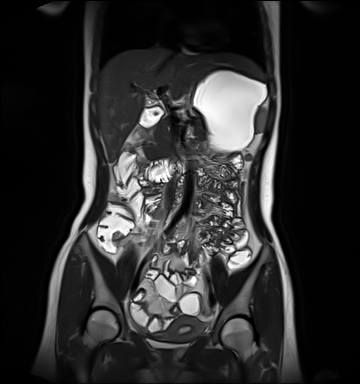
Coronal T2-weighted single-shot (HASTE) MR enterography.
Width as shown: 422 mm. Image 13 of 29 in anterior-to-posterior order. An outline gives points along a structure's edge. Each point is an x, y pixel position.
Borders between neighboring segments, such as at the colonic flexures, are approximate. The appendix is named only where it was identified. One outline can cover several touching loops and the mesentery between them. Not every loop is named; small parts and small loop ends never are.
Bowel segments:
- Stomach: outline (138, 127) (142, 128) (148, 133) (147, 138) (139, 142) (142, 145) (143, 155) (146, 158) (146, 161) (143, 164) (140, 164) (137, 161) (135, 145) (138, 142) (133, 137) (133, 133); outline (221, 66) (265, 82) (269, 88) (267, 97) (254, 118) (255, 133) (253, 139) (244, 150) (230, 154) (216, 152) (209, 147) (203, 120) (190, 102) (190, 91) (194, 84) (206, 74)
- Duodenum: outline (155, 105) (162, 107) (164, 114) (154, 126) (145, 129) (139, 125) (137, 121) (140, 111) (143, 108); outline (183, 154) (187, 157) (188, 163) (185, 166) (187, 171) (180, 174) (177, 173) (168, 182) (151, 182) (139, 170) (140, 167) (147, 162) (161, 157) (169, 157) (173, 162) (175, 162) (180, 159); outline (198, 142) (206, 143) (213, 153) (212, 156) (208, 157) (204, 153) (198, 151) (195, 147) (196, 143)
- Small intestine (jejunum and ileum): outline (116, 232) (119, 232) (124, 237) (125, 240) (132, 242) (132, 247) (129, 250) (125, 249) (125, 243) (123, 245) (119, 245) (112, 240) (112, 237); outline (141, 287) (145, 290) (146, 294) (138, 302) (146, 302) (147, 308) (152, 315) (158, 314) (164, 318) (171, 317) (169, 309) (174, 303) (177, 305) (180, 315) (173, 320) (167, 330) (157, 333) (149, 333) (144, 327) (135, 323) (131, 318) (129, 313) (131, 297); outline (139, 176) (144, 176) (149, 182) (163, 186) (160, 189) (162, 203) (153, 214) (146, 213) (144, 210) (144, 194) (143, 188) (138, 180); outline (238, 153) (240, 153) (243, 159) (243, 165) (242, 168) (237, 170) (240, 176) (240, 185) (237, 191) (242, 200) (242, 219) (249, 233) (249, 240) (244, 246) (237, 248) (226, 259) (216, 251) (212, 258) (201, 269) (197, 282) (189, 291) (188, 287) (184, 284) (181, 287) (182, 296) (179, 296) (175, 301) (164, 299) (157, 291) (155, 284) (144, 277) (144, 273) (149, 269) (149, 263) (153, 256) (158, 256) (154, 264) (158, 267) (162, 274) (163, 264) (167, 260) (171, 261) (168, 267) (172, 270) (181, 272) (186, 267) (183, 259) (174, 252) (167, 255) (159, 254) (163, 245) (162, 239) (165, 237) (185, 239) (189, 243) (186, 251) (190, 257) (190, 262) (192, 263) (199, 255) (199, 251) (202, 249) (202, 245) (196, 238) (195, 225) (200, 221) (207, 221) (213, 215) (219, 216) (222, 224) (226, 219) (224, 211) (213, 203) (211, 209) (205, 215) (195, 215) (193, 213) (192, 207) (195, 200) (200, 198) (203, 208) (208, 202) (208, 200) (201, 194) (201, 186) (198, 184) (200, 177) (196, 172) (196, 168) (200, 167) (212, 180) (216, 179) (218, 167) (222, 163) (229, 163) (229, 158), excluding the area inside outline (226, 185) (228, 187) (229, 187) (230, 189) (229, 188) (224, 188) (224, 186) (225, 186), outline (206, 188) (208, 188) (213, 191) (221, 191) (222, 190) (223, 196) (222, 195) (220, 195) (219, 194) (217, 194) (216, 193) (209, 193) (208, 192) (206, 192), outline (231, 203) (232, 203) (233, 204) (234, 204) (234, 212) (236, 214) (236, 215) (235, 215) (234, 216) (234, 215) (233, 214) (234, 213) (234, 206), outline (203, 232) (203, 236) (204, 237) (204, 238) (203, 238) (201, 236) (201, 233) (202, 233) and outline (229, 232) (229, 233) (227, 236) (222, 238) (219, 241) (219, 246) (218, 247) (216, 247) (215, 246) (217, 244) (217, 241) (215, 239) (214, 239) (212, 241) (213, 237) (214, 236) (215, 237) (219, 237) (221, 235) (224, 235); outline (181, 174) (184, 175) (185, 179) (181, 191) (180, 203) (174, 214) (169, 219) (169, 223) (163, 227) (165, 215) (173, 204) (174, 189) (177, 178)
- Cecum: outline (99, 226) (116, 229) (111, 237) (111, 240) (118, 247) (116, 253) (109, 253) (98, 246) (96, 242) (96, 228)
- Ascending colon: outline (111, 193) (118, 197) (120, 202) (132, 212) (134, 227) (127, 236) (124, 236) (116, 228) (98, 225) (98, 221) (107, 205)
- Transverse colon: outline (124, 149) (135, 151) (138, 167) (137, 180) (143, 196) (142, 209) (149, 215) (149, 220) (140, 226) (135, 225) (135, 214) (121, 201) (116, 193) (116, 179) (112, 172) (112, 167)
- Sigmoid colon: outline (184, 285) (188, 289) (186, 293) (196, 290) (201, 294) (200, 313) (195, 316) (182, 313) (177, 304) (177, 299) (182, 297) (184, 294) (182, 290); outline (245, 246) (250, 248) (252, 252) (249, 260) (235, 269) (230, 270) (225, 265) (226, 261) (236, 250)